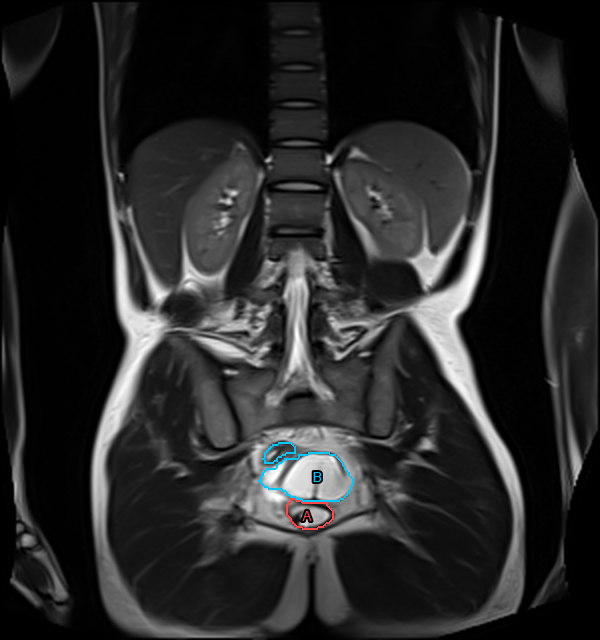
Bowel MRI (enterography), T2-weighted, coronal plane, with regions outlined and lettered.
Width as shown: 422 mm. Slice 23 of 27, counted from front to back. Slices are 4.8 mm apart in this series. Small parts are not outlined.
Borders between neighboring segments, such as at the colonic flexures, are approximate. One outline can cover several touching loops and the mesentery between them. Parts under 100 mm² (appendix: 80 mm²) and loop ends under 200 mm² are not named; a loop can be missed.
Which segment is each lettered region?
A: rectum
B: sigmoid colon